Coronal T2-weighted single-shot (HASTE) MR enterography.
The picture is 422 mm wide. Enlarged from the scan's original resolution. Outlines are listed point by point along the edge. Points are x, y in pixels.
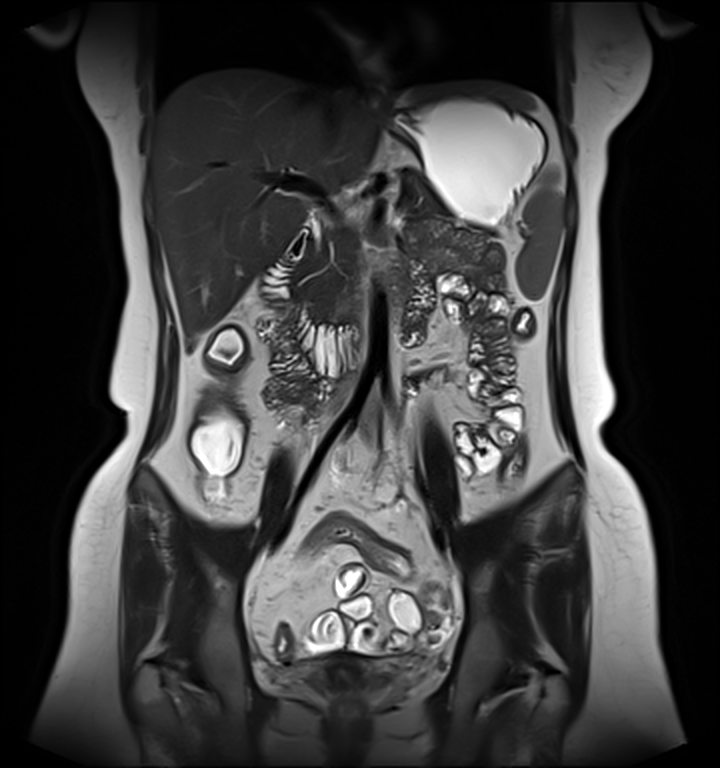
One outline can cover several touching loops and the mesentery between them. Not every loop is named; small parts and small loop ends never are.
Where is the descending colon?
Outline (520, 306) (527, 306) (535, 312) (535, 333) (529, 339) (520, 339) (510, 329) (510, 318).
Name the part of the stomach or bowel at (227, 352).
Transverse colon.
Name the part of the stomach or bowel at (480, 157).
Stomach.
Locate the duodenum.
Outline (302, 226) (311, 228) (311, 245) (299, 260) (293, 278) (299, 301) (309, 304) (316, 322) (355, 320) (361, 326) (361, 367) (343, 381) (320, 377) (298, 349) (286, 314) (268, 311) (258, 301) (258, 282) (264, 268); outline (390, 246) (403, 258) (407, 284) (405, 315) (399, 331) (390, 327) (390, 298) (384, 285) (386, 252).
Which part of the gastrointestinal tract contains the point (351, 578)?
Jejunum/ileum.
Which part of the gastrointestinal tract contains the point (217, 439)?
Ascending colon.
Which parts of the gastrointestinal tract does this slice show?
The slice passes through the stomach to the left of the midline, the duodenum, the jejunum/ileum on both sides of the midline, the ascending colon to the right of the midline, the transverse colon to the right of the midline, the descending colon to the left of the midline, the sigmoid colon on both sides of the midline and the rectum.